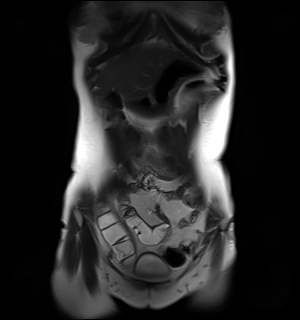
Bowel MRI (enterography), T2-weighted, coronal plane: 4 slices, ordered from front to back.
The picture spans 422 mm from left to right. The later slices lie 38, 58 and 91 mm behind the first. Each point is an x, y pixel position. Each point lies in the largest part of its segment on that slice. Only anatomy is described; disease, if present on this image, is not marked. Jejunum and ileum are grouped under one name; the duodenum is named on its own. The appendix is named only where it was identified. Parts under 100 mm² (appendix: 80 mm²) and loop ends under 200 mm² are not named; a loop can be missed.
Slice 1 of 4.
Stomach (178, 71), small intestine (jejunum and ileum) (107, 231), cecum (108, 218), transverse colon (193, 85), descending colon (189, 247), sigmoid colon (175, 257).
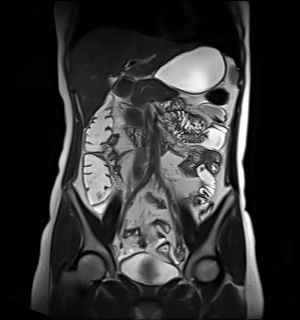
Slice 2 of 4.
Stomach (199, 70), duodenum (135, 134), small intestine (jejunum and ileum) (212, 181), ascending colon (96, 180), transverse colon (215, 136), descending colon (211, 205), sigmoid colon (164, 247).
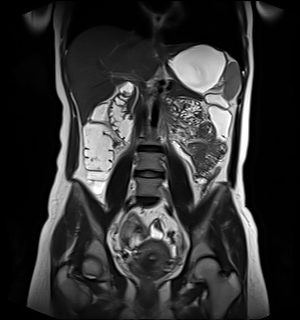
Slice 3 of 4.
Stomach (199, 68), duodenum (121, 121), small intestine (jejunum and ileum) (176, 146), ascending colon (97, 150), transverse colon (218, 107), descending colon (210, 176), sigmoid colon (171, 234).
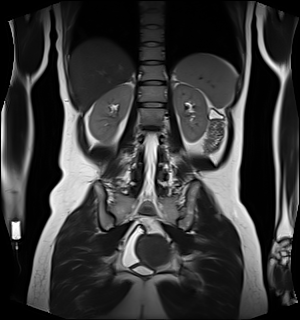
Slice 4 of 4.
Small intestine (jejunum and ileum) (216, 141), descending colon (214, 114), rectum (130, 259).
Course from stomach to rectum: stomach (slices 1, 2 and 3); duodenum (slices 2 and 3); small intestine (jejunum and ileum) (slices 1, 2, 3 and 4); cecum (slice 1); ascending colon (slices 2 and 3); transverse colon (slices 1, 2 and 3); descending colon (slices 1, 2, 3 and 4); sigmoid colon (slices 1, 2 and 3); rectum (slice 4).